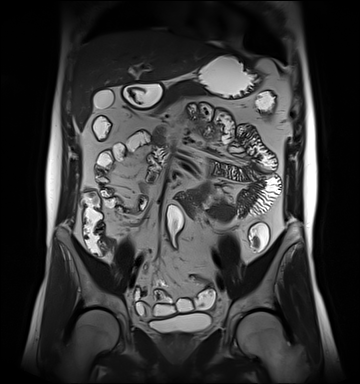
Coronal T2-weighted MRI of the abdomen and pelvis (MR enterography).
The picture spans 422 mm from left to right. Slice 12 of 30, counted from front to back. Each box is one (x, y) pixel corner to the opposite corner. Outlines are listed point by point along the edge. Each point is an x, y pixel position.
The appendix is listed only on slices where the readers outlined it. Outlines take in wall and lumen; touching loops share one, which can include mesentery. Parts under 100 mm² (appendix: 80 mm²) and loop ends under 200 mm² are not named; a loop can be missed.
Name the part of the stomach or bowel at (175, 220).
Sigmoid colon.
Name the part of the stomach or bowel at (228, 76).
Stomach.
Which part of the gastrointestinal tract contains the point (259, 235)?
Descending colon.
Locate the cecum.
Box (81, 224) to (109, 256).
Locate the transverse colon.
Box (91, 115) to (112, 141); outline 266,89 267,89 267,93 263,105 258,110 254,104 254,100 258,93.
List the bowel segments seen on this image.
Seen on this image: the stomach on both sides of the midline, the small intestine (jejunum and ileum) on both sides of the midline, the cecum on the patient's right, the ascending colon on the patient's right, the transverse colon on both sides of the midline, the descending colon on the patient's left and the sigmoid colon.